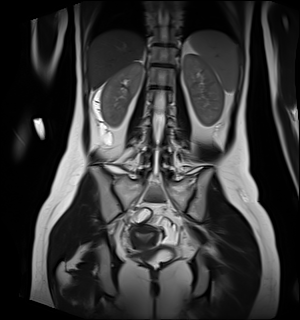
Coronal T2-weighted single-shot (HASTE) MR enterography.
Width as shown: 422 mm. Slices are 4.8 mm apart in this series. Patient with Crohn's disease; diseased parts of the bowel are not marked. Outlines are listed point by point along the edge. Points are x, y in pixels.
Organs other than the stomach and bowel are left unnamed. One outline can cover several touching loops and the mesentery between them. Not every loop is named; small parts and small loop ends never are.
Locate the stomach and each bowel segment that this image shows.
The slice passes through the ascending colon on the right side, the sigmoid colon on both sides and the rectum.
Ascending colon: outline (99, 89) (101, 89) (99, 95) (100, 113) (104, 122) (112, 134) (112, 143) (109, 146) (106, 146) (103, 143) (99, 133) (96, 117) (92, 109) (92, 97).
The sigmoid colon lies at outline (143, 207) (150, 208) (152, 210) (153, 217) (155, 215) (161, 215) (169, 218) (175, 223) (179, 233) (179, 243) (177, 245) (163, 243) (163, 234) (157, 226) (154, 226) (148, 222) (135, 222) (133, 220) (134, 214).
The rectum is seen at outline (160, 245) (172, 248) (175, 252) (175, 256) (171, 260) (162, 264) (158, 268) (154, 269) (143, 261) (143, 258) (148, 256).